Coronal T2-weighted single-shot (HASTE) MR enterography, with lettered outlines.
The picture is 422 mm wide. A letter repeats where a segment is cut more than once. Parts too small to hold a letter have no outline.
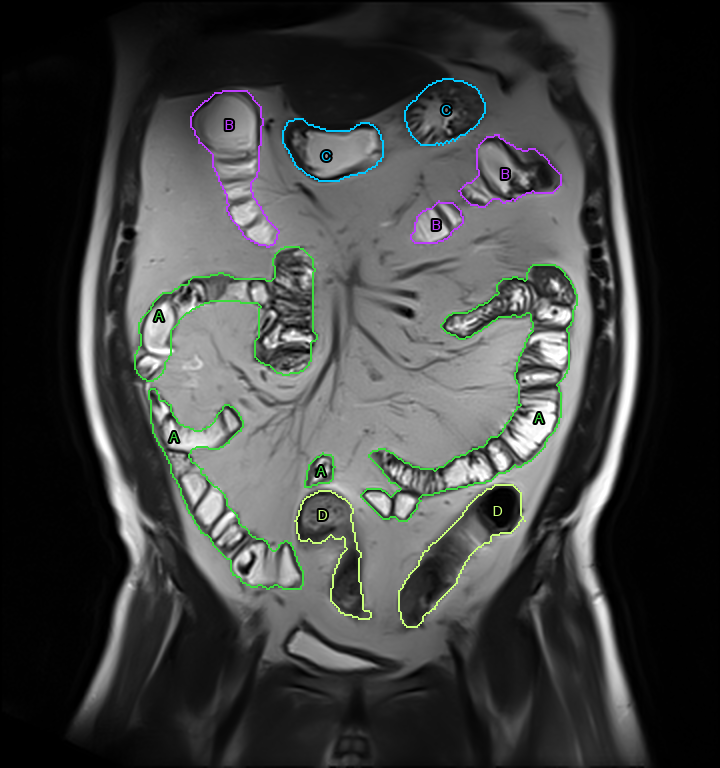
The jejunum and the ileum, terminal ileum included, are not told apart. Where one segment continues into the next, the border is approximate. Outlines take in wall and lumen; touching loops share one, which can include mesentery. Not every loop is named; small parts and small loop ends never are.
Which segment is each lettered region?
A: small intestine
B: transverse colon
C: stomach
D: sigmoid colon